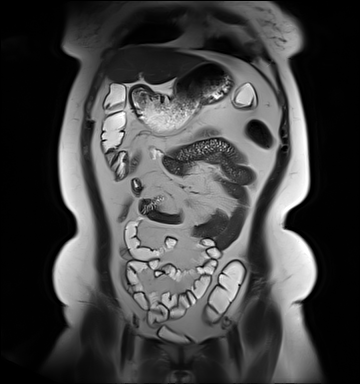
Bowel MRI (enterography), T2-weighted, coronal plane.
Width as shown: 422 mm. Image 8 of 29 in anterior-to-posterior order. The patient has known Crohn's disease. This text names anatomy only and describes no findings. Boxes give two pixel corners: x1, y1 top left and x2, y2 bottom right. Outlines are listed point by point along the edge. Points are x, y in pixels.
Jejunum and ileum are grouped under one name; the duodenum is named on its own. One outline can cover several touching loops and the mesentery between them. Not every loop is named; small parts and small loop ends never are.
This slice shows the stomach on both sides, the small intestine on both sides, the transverse colon on both sides, the descending colon on the left side and the sigmoid colon on the left side.
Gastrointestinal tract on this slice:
- Stomach: outline 206,60 222,63 234,77 234,86 223,99 202,106 185,128 173,135 156,135 140,123 132,111 128,98 128,92 134,84 145,83 155,92 170,95 173,92 172,83 185,70
- Small intestine: outline 130,197 132,197 133,200 130,204 127,215 122,222 117,222 115,218 120,212 125,201; outline 206,126 215,127 220,131 220,133 210,134 207,137 224,137 246,155 248,162 242,164 250,167 256,173 254,181 245,186 250,197 250,205 247,208 248,212 239,237 232,245 222,251 223,256 217,260 218,267 212,275 211,285 206,293 191,305 185,315 179,320 167,320 160,327 154,329 145,322 145,312 140,309 136,301 119,283 119,269 125,261 119,255 118,249 126,246 122,236 122,228 127,220 141,218 142,221 137,228 136,236 140,238 141,246 148,246 153,249 162,244 163,238 166,235 176,238 178,240 177,245 163,254 160,258 170,261 180,269 188,269 201,265 207,259 205,247 199,243 199,240 202,238 192,235 192,228 208,220 215,208 220,208 230,217 232,209 239,204 235,198 222,189 219,182 215,179 216,176 224,176 216,164 198,160 192,164 183,176 177,176 169,173 162,163 163,153 167,149 176,145 188,145 194,141 205,139 206,136 181,141, excluding the area inside outline 148,268 152,270 152,275 155,278 159,278 165,274 174,282 179,282 185,275 189,274 194,279 191,282 189,288 185,289 182,292 175,293 168,289 160,293 157,290 149,290 147,292 139,274; box x1=129 y1=150 x2=141 y2=173; box x1=130 y1=177 x2=144 y2=197; outline 158,195 164,196 164,199 157,205 158,209 165,213 180,213 183,217 183,222 181,224 163,224 155,222 149,220 144,214 138,212 139,199 152,199
- Transverse colon: box x1=100 y1=82 x2=129 y2=180; box x1=148 y1=145 x2=163 y2=159; box x1=230 y1=82 x2=259 y2=111
- Descending colon: box x1=244 y1=119 x2=272 y2=148
- Sigmoid colon: outline 234,258 242,261 245,265 247,269 246,278 240,285 235,299 229,305 220,320 214,324 206,325 202,320 203,305 206,303 209,292 216,284 217,275 222,267